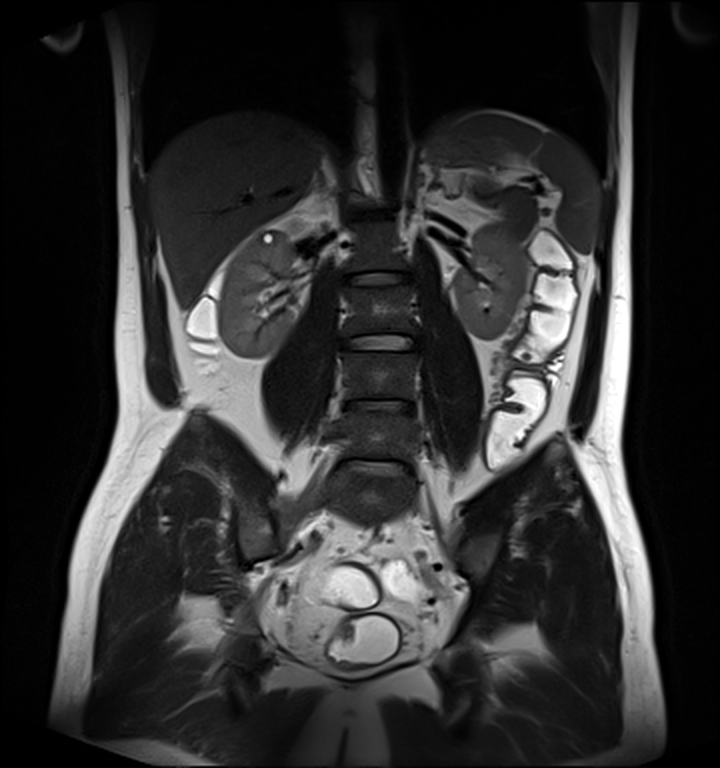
Bowel MRI (enterography), T2-weighted, coronal plane.
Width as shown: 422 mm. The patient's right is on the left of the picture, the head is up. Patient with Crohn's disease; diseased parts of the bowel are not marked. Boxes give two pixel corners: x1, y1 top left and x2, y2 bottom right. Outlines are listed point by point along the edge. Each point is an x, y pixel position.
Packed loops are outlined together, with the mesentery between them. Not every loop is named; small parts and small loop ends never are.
Small intestine: box x1=548 y1=354 x2=563 y2=383.
Ascending colon: outline 220,268 223,268 223,283 217,302 217,331 223,347 217,371 204,375 188,349 182,326 186,314.
The descending colon is seen at outline 538,228 553,230 575,256 581,297 569,341 543,366 543,377 551,390 545,417 513,459 497,471 488,471 482,463 484,424 488,412 502,399 502,376 508,367 504,346 524,327 530,284 536,271 526,255 526,244.
The sigmoid colon is seen at box x1=318 y1=558 x2=421 y2=611.
The rectum lies at box x1=324 y1=608 x2=403 y2=671.